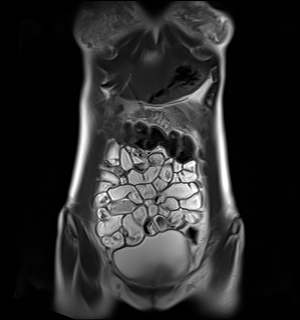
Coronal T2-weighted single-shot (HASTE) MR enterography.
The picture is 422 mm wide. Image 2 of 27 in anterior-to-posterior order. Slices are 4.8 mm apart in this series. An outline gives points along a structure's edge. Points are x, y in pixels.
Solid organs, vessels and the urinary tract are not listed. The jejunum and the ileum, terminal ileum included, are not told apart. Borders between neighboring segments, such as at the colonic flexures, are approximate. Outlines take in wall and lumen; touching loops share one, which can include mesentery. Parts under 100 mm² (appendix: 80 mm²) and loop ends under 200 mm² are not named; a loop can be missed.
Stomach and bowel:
- Stomach: outline (182, 65) (190, 66) (193, 69) (202, 73) (205, 77) (203, 83) (193, 91) (171, 101) (161, 104) (151, 103) (149, 101) (149, 96) (156, 90) (166, 85) (171, 77) (171, 71)
- Small bowel: outline (112, 141) (116, 141) (120, 145) (131, 146) (146, 151) (150, 151) (157, 146) (160, 146) (169, 157) (180, 163) (186, 163) (194, 160) (196, 162) (196, 171) (198, 180) (200, 182) (200, 192) (202, 195) (202, 204) (199, 209) (201, 212) (200, 219) (194, 223) (188, 223) (181, 228) (168, 227) (154, 235) (146, 235) (137, 244) (124, 244) (119, 247) (108, 247) (103, 245) (100, 241) (100, 238) (95, 232) (95, 226) (98, 221) (96, 209) (92, 208) (90, 204) (94, 199) (95, 183) (98, 182) (97, 173) (100, 170) (98, 168) (98, 164) (103, 162) (108, 145); outline (173, 106) (176, 106) (188, 120) (187, 124) (183, 128) (178, 128) (171, 125) (170, 128) (166, 130) (158, 123) (151, 122) (147, 116) (133, 117) (131, 115) (134, 111) (140, 111) (146, 108) (153, 108) (159, 112) (163, 107)
- Transverse colon: outline (119, 104) (123, 106) (123, 109) (117, 116) (122, 124) (125, 121) (132, 123) (136, 121) (149, 122) (152, 124) (158, 124) (166, 131) (174, 130) (180, 135) (189, 136) (196, 146) (194, 156) (197, 160) (196, 161) (193, 159) (186, 162) (180, 162) (171, 157) (160, 145) (157, 145) (150, 150) (146, 150) (138, 146) (135, 147) (120, 144) (115, 139) (109, 139) (107, 137) (107, 129) (116, 115) (114, 110)
- Sigmoid colon: outline (189, 226) (192, 226) (199, 230) (196, 237) (196, 243) (193, 243) (185, 235) (187, 227)